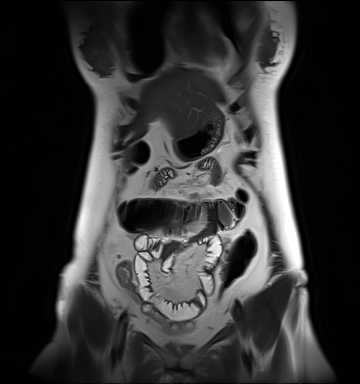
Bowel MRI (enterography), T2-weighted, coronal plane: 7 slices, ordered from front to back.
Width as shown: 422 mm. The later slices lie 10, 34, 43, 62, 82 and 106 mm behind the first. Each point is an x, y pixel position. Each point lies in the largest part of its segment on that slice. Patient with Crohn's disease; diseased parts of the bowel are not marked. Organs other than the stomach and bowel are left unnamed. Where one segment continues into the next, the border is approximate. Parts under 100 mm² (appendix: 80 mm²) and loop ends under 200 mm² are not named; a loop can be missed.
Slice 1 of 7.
Stomach (194, 146), small intestine (jejunum and ileum) (216, 244), transverse colon (175, 218), descending colon (239, 256), sigmoid colon (226, 280).
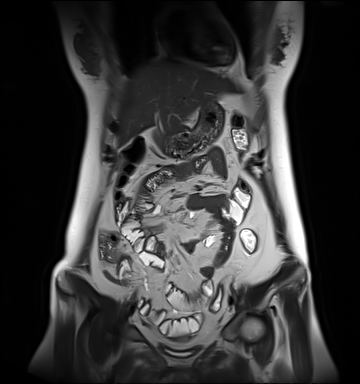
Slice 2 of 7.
Stomach (182, 144), small intestine (jejunum and ileum) (144, 255), appendix (108, 275), ascending colon (107, 240), transverse colon (133, 154), descending colon (249, 239), sigmoid colon (215, 305).
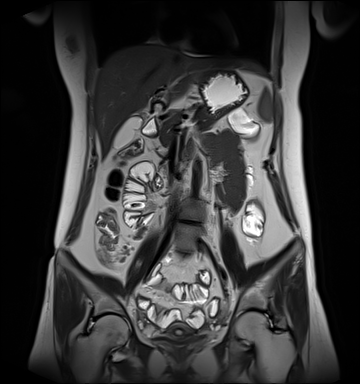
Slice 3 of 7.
Stomach (222, 91), duodenum (150, 129), small intestine (jejunum and ileum) (241, 158), cecum (104, 255), ascending colon (106, 222), transverse colon (137, 147), descending colon (252, 223), sigmoid colon (214, 306).
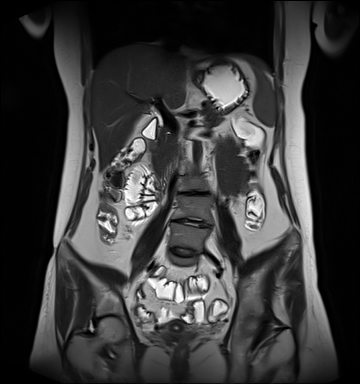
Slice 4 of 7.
Stomach (224, 83), duodenum (150, 131), small intestine (jejunum and ileum) (179, 296), ascending colon (107, 217), transverse colon (135, 151), descending colon (253, 137), sigmoid colon (218, 307).
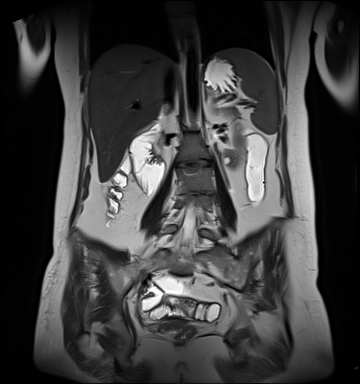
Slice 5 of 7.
Stomach (219, 75), duodenum (148, 169), small intestine (jejunum and ileum) (155, 299), ascending colon (114, 194), descending colon (257, 146), sigmoid colon (209, 312), rectum (189, 332).
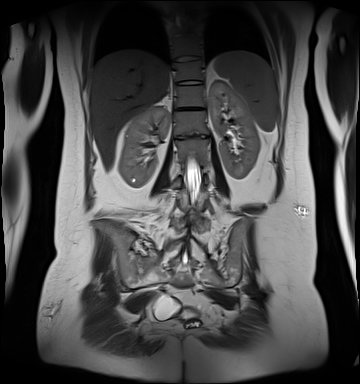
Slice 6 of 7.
Rectum (167, 307).
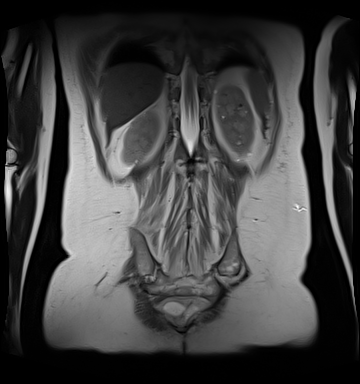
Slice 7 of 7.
Rectum (174, 308).
In order along the tract: stomach (slices 1, 2, 3, 4 and 5); duodenum (slices 3, 4 and 5); small intestine (jejunum and ileum) (slices 1, 2, 3, 4 and 5); appendix (slice 2); cecum (slice 3); ascending colon (slices 2, 3, 4 and 5); transverse colon (slices 1, 2, 3 and 4); descending colon (slices 1, 2, 3, 4 and 5); sigmoid colon (slices 1, 2, 3, 4 and 5); rectum (slices 5, 6 and 7).